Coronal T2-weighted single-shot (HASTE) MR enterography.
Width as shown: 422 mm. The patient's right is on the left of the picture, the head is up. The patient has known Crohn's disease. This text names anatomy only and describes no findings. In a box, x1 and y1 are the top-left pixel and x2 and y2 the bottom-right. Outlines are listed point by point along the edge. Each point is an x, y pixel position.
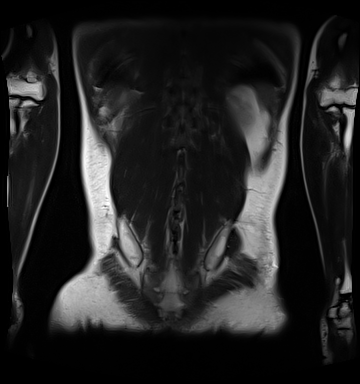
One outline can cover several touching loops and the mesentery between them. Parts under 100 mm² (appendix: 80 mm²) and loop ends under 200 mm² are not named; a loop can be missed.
No stomach, small bowel, colon or rectum is identified on this slice.